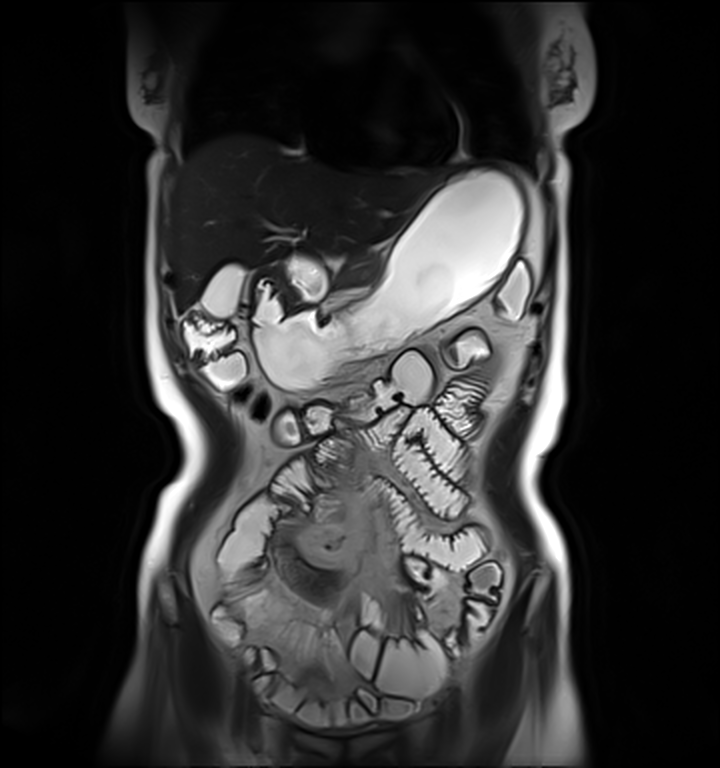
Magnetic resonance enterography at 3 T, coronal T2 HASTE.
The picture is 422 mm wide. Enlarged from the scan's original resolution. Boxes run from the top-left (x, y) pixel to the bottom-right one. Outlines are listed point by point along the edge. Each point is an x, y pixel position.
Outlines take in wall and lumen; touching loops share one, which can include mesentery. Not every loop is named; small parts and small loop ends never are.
Seen on this image: the stomach on both sides of the midline, the duodenum, the small bowel on both sides of the midline, the transverse colon on both sides of the midline, the descending colon on the patient's left and the sigmoid colon on the patient's left.
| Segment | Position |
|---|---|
| stomach | outline 490,164 507,166 519,176 531,206 531,219 507,273 489,295 429,335 327,389 286,393 266,381 254,363 248,311 248,288 262,268 279,268 293,288 297,303 321,308 325,318 330,310 350,300 355,302 374,285 390,244 448,174 |
| duodenum | box (280, 246) to (331, 303) |
| small bowel | outline 472,370 489,376 491,393 487,398 485,429 473,436 473,447 461,476 471,496 469,507 453,521 438,521 422,505 412,484 389,463 372,459 374,456 367,453 354,455 349,467 335,468 337,479 329,490 343,502 341,517 321,523 310,517 293,526 296,552 318,570 343,572 343,591 339,592 335,607 324,609 302,599 293,589 286,589 278,571 261,582 267,590 267,617 257,633 252,633 247,624 243,644 246,648 250,644 269,646 279,654 279,671 284,676 308,690 339,698 352,686 363,688 366,680 338,655 333,658 335,681 324,681 317,657 313,665 302,665 300,658 286,649 285,639 281,645 274,643 276,628 292,616 300,622 333,622 347,640 360,627 362,594 373,592 379,602 383,633 399,640 412,631 406,602 415,596 449,662 445,689 421,713 409,719 364,723 327,733 310,729 269,699 254,697 252,676 240,661 242,650 226,651 208,627 210,606 214,602 224,603 216,554 232,523 232,512 250,494 259,492 264,482 271,482 272,472 294,452 303,452 322,438 369,428 398,406 421,410 452,374, minus the area inside outline 276,528 277,528 277,533 275,534 275,547 274,547 270,540 272,539 272,536 274,535 274,532 276,531; outline 368,472 383,474 403,490 411,498 430,534 451,534 466,522 483,524 497,538 493,553 477,565 450,571 421,555 404,551 396,541 394,526 380,511 378,498 366,497 362,493 360,480 |
| transverse colon | outline 194,308 214,322 231,320 239,328 237,347 245,350 251,368 247,375 256,390 263,388 271,394 274,414 284,406 297,408 312,398 341,402 369,390 374,376 385,378 390,360 406,348 429,346 433,350 439,383 433,397 421,407 398,405 369,427 322,437 309,445 278,447 268,431 269,419 265,423 252,421 243,407 230,403 192,371 190,354 182,345 180,322; box (438, 326) to (493, 373); outline 520,256 527,258 533,270 533,293 525,315 517,321 506,321 492,313 492,296 |
| descending colon | outline 486,560 495,560 503,566 499,603 482,599 475,593 464,595 464,572 |
| sigmoid colon | outline 402,552 421,556 447,570 449,585 433,607 426,607 424,598 402,579 398,565; outline 466,594 489,600 497,609 491,627 479,643 469,653 460,655 457,661 450,661 446,657 444,634 450,626 460,625 460,600 |